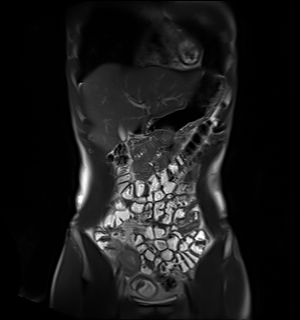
Coronal T2-weighted MRI of the abdomen and pelvis (MR enterography).
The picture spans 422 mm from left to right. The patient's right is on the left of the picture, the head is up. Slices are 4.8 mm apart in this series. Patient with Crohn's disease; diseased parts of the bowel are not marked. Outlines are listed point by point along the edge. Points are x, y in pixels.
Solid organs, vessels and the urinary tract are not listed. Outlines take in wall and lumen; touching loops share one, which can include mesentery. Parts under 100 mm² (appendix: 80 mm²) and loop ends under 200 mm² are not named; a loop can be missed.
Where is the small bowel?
Outline 191,161 191,164 188,166 189,182 192,187 191,192 195,197 199,213 198,226 194,235 194,241 189,248 179,252 174,252 172,258 158,263 156,273 152,273 148,276 157,287 156,293 149,298 145,298 130,286 130,282 139,273 132,273 130,278 127,279 121,267 121,263 105,248 106,245 103,242 103,240 106,237 110,237 111,235 104,227 102,220 107,213 114,210 113,208 111,208 111,203 116,199 119,198 126,202 130,202 136,200 136,198 150,194 160,188 165,182 174,177 184,166, minus the area inside outline 131,219 133,219 138,226 128,237 127,240 131,246 127,244 124,245 123,241 125,241 126,238 123,230 119,228 124,222; outline 159,130 171,133 174,139 183,138 184,141 181,144 181,148 173,157 171,162 163,167 155,175 147,178 135,178 132,167 134,162 131,159 128,140 142,140 149,134.
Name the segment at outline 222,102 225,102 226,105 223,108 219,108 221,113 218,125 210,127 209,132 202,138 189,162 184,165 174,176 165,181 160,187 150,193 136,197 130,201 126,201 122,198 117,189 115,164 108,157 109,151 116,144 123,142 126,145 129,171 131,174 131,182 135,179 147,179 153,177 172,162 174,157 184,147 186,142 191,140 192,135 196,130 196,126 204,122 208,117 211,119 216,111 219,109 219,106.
Transverse colon.
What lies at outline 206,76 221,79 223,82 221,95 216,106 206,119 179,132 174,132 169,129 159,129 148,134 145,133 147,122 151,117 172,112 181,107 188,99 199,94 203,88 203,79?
Stomach.
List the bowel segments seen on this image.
This slice shows the stomach, the small bowel on both sides of the midline, the ascending colon on the patient's right, the transverse colon on both sides of the midline and the sigmoid colon.